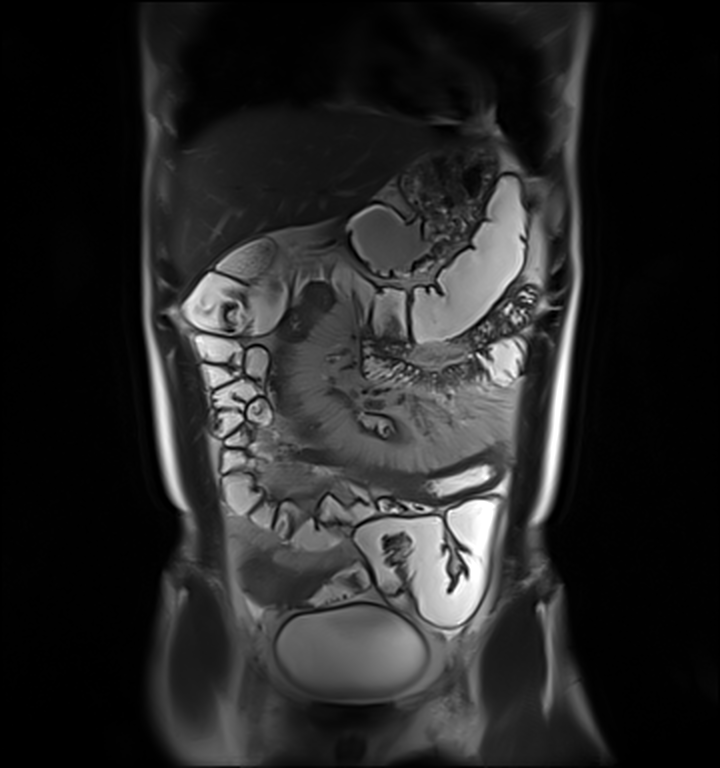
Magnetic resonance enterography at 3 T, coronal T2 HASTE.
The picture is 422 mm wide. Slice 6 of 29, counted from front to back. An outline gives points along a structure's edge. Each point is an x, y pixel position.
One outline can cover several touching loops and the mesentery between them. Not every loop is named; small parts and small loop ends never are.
Seen on this image: the stomach, the small intestine (jejunum and ileum) on both sides of the midline, the transverse colon on both sides of the midline, the descending colon on the patient's left and the sigmoid colon.
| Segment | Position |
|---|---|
| stomach | outline 454,134 487,138 499,160 497,175 467,241 413,277 378,279 370,275 330,233 330,226 372,200 405,210 396,187 398,174 416,154 |
| small intestine (jejunum and ileum) | outline 314,280 327,282 335,290 337,301 329,311 322,313 313,322 307,337 303,341 291,346 289,359 287,360 287,373 289,374 287,383 289,384 289,389 295,392 301,400 301,413 308,418 313,418 321,426 321,433 315,442 318,448 323,448 332,454 341,454 356,464 358,462 375,462 380,468 395,470 396,472 431,472 432,470 439,470 440,468 451,466 492,444 503,444 509,456 509,465 503,474 503,479 495,489 487,493 476,493 475,495 468,495 455,503 446,503 437,510 437,513 404,515 397,519 358,521 353,526 353,541 359,548 363,561 367,564 373,587 356,595 349,603 341,607 324,609 323,611 278,609 273,605 262,605 254,601 242,589 242,580 240,579 242,564 254,556 263,556 276,566 296,574 303,574 304,572 327,574 340,566 349,564 352,560 357,560 360,557 360,552 349,539 342,541 335,549 325,553 296,551 282,545 273,533 254,527 245,517 236,517 226,509 220,497 220,486 218,485 218,450 220,449 220,442 215,437 212,437 208,427 208,400 198,375 198,360 190,345 190,334 192,330 197,330 198,332 217,334 218,336 257,340 258,342 263,342 266,346 271,346 274,343 274,336 270,334 282,323 290,308 298,301 304,286 309,286, excluding the area inside outline 276,416 283,416 286,420 289,420 289,427 295,438 295,443 286,441 282,434 272,427 276,421 and outline 284,454 307,464 314,476 331,478 339,466 364,480 377,482 387,491 374,493 365,481 344,479 341,485 347,494 345,497 331,489 311,499 295,495 276,497 264,483 264,472; outline 360,408 385,412 395,418 403,437 399,441 382,441 360,431 354,417; outline 516,282 535,284 541,295 533,312 525,371 509,387 466,387 455,397 442,399 419,383 376,389 362,377 362,318 382,340 413,342 407,359 426,370 435,370 446,361 454,342 483,320 |
| transverse colon | outline 504,170 517,172 533,184 539,196 529,224 527,263 493,309 467,333 451,341 416,345 413,341 378,337 362,317 356,298 344,293 329,277 316,277 304,285 285,315 267,333 253,337 198,331 180,315 180,302 198,278 230,250 256,238 271,240 285,254 292,272 300,256 337,252 354,270 376,284 409,288 431,282 438,268 468,243 482,217 484,200 496,176 |
| descending colon | outline 494,494 501,496 503,509 493,546 489,589 475,617 465,627 454,629 450,596 460,571 462,544 442,514 466,498 491,498 |
| sigmoid colon | outline 422,514 441,514 447,520 443,549 451,562 449,573 453,578 449,596 453,629 438,629 422,621 413,609 390,607 376,591 368,564 354,541 354,526 358,522 |